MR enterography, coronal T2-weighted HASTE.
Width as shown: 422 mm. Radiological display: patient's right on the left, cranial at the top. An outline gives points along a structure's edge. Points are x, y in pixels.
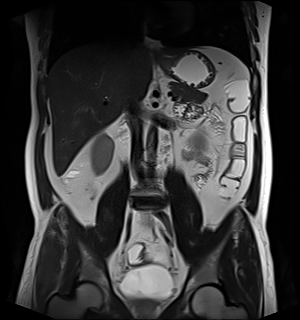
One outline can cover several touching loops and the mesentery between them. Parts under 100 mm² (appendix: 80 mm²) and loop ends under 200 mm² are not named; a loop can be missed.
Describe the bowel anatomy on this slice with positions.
The slice passes through the stomach on the left side, the duodenum on both sides, the small intestine (jejunum and ileum) on the left side, the ascending colon on the right side, the descending colon on the left side and the sigmoid colon.
Stomach: outline 188,50 201,52 213,64 216,71 215,76 212,82 208,85 200,88 193,88 179,82 165,73 163,69 169,61.
Duodenum, 2 separate parts: outline 124,117 126,119 128,125 128,138 123,143 118,140 117,126 120,120; outline 176,102 188,104 181,120 177,119 173,114 173,105.
The small intestine (jejunum and ileum) appears in 2 parts: outline 189,102 203,106 216,107 224,123 225,127 223,132 221,134 217,134 214,131 213,126 206,121 203,121 201,118 198,118 190,122 182,121 189,106; outline 216,151 218,152 215,163 215,174 201,188 199,188 193,181 192,177 195,174 203,173 207,170 207,168 202,165 199,162 199,160 204,156 214,154.
The ascending colon occupies outline 71,169 78,170 78,173 68,181 65,181 65,176 67,172.
Descending colon: outline 235,79 247,80 251,92 250,103 243,113 247,119 245,141 246,166 237,191 229,200 224,201 218,194 220,185 218,181 230,161 229,150 232,144 230,136 231,120 237,115 229,110 227,106 228,98 223,87 227,82.
The sigmoid colon is seen at outline 136,242 144,243 146,255 150,260 150,262 140,266 131,266 128,264 127,250 132,244.